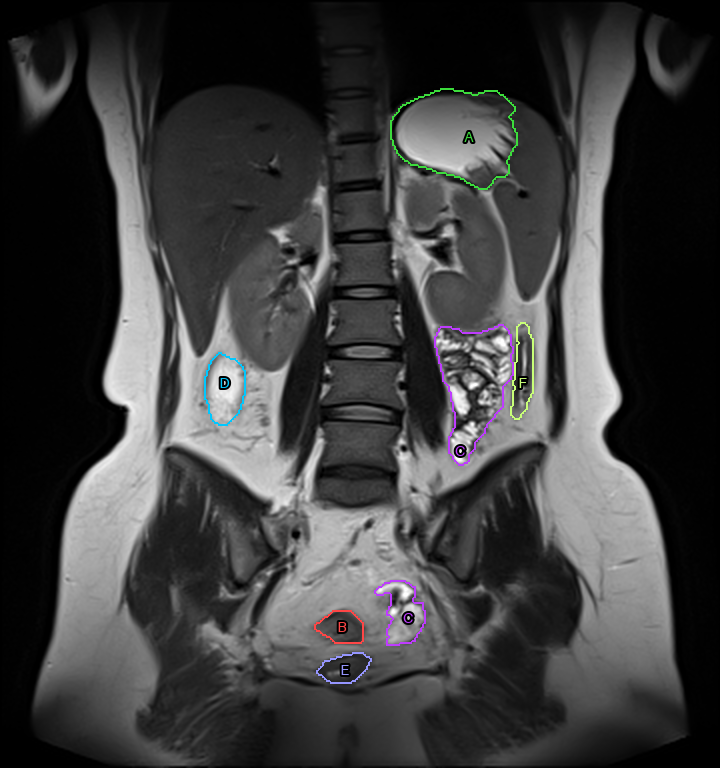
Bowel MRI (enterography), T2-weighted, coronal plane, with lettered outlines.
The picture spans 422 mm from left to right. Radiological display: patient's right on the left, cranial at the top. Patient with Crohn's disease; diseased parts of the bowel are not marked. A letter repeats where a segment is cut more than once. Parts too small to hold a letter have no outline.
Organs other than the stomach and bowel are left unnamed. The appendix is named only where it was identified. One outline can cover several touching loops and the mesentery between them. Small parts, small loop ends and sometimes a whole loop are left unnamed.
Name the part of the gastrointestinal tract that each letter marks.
A: stomach
B: sigmoid colon
C: small intestine (jejunum and ileum)
D: ascending colon
E: rectum
F: descending colon